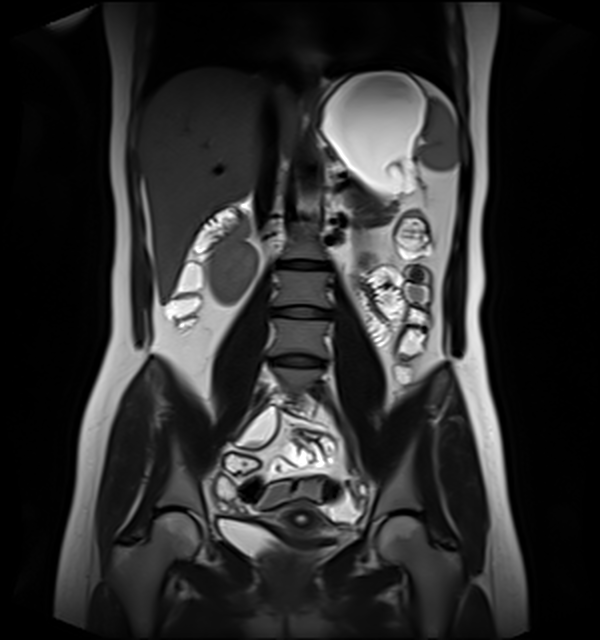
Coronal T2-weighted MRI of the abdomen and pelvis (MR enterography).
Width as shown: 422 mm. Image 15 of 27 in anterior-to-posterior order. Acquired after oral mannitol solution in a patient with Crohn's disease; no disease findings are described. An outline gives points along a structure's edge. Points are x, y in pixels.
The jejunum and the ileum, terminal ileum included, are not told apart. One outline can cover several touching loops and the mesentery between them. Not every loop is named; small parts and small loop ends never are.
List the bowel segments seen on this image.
The slice passes through the stomach to the left of the midline, the duodenum to the right of the midline, the jejunum/ileum on both sides of the midline, the ascending colon to the right of the midline, the transverse colon to the left of the midline, the descending colon to the left of the midline and the sigmoid colon on both sides of the midline.
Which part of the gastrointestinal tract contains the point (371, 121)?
Stomach.
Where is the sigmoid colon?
Outline (266, 406) (277, 408) (279, 431) (267, 447) (259, 451) (243, 452) (261, 460) (261, 467) (251, 473) (259, 474) (266, 482) (314, 474) (335, 478) (358, 498) (365, 496) (369, 500) (365, 515) (357, 523) (332, 525) (330, 508) (327, 505) (320, 507) (305, 497) (290, 497) (271, 511) (260, 511) (240, 499) (240, 488) (228, 475) (230, 472) (222, 465) (222, 460) (230, 452) (242, 451) (234, 445) (236, 438) (242, 428).
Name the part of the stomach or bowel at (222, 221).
Duodenum.
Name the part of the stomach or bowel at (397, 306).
Jejunum/ileum.